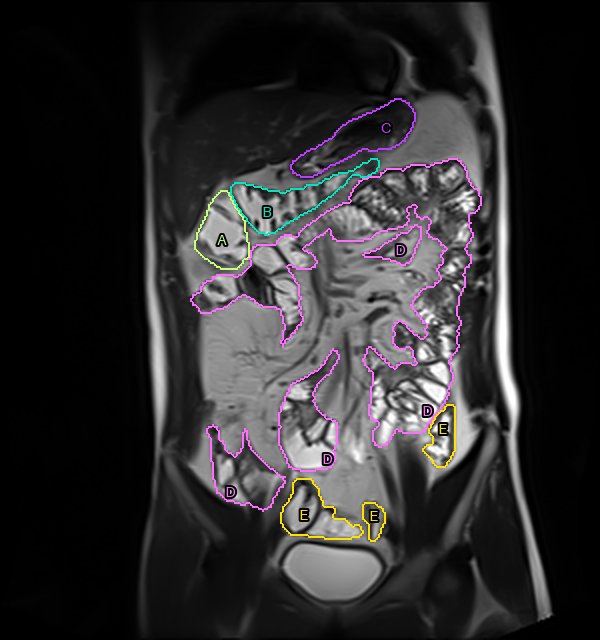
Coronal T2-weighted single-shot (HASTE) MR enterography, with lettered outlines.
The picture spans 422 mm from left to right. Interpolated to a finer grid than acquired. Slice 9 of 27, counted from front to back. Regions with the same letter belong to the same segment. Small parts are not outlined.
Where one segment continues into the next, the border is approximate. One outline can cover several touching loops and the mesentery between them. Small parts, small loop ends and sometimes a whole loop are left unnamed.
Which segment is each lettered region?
A: ascending colon
B: transverse colon
C: stomach
D: jejunum/ileum
E: sigmoid colon